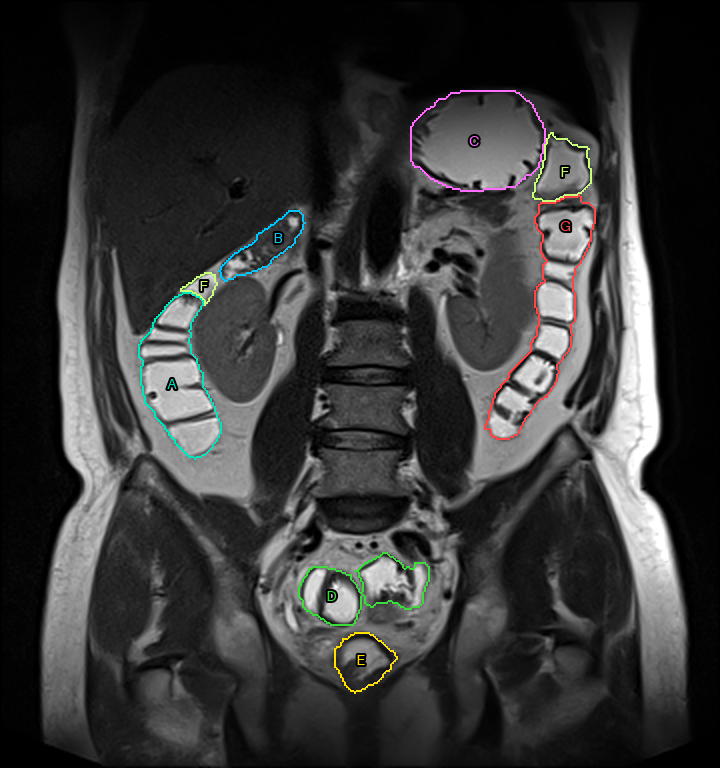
Coronal T2-weighted MRI of the abdomen and pelvis (MR enterography), with regions outlined and lettered.
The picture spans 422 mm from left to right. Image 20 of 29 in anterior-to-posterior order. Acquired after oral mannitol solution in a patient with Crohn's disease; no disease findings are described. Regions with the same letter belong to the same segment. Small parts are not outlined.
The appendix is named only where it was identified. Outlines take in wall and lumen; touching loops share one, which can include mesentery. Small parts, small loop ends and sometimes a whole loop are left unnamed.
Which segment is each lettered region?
A: ascending colon
B: duodenum
C: stomach
D: sigmoid colon
E: rectum
F: transverse colon
G: descending colon